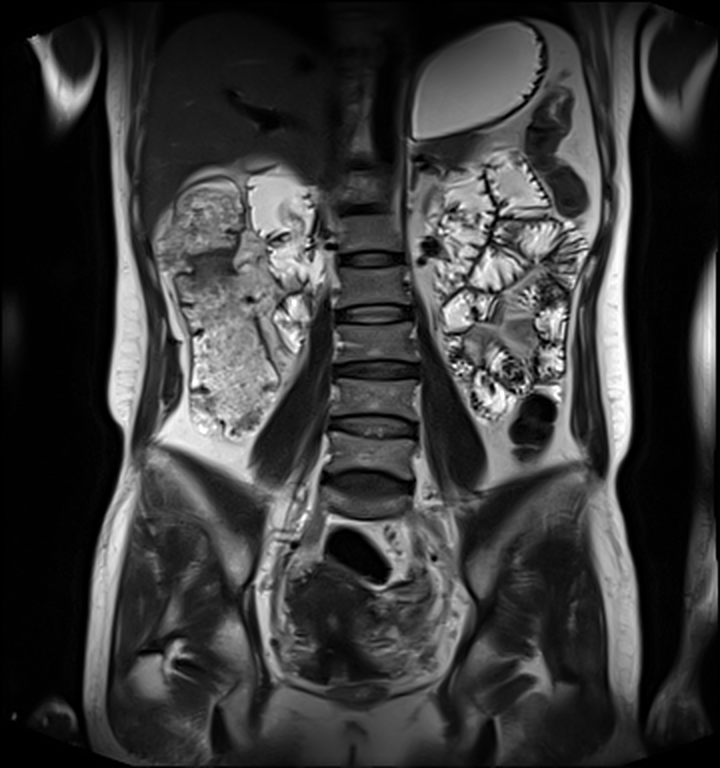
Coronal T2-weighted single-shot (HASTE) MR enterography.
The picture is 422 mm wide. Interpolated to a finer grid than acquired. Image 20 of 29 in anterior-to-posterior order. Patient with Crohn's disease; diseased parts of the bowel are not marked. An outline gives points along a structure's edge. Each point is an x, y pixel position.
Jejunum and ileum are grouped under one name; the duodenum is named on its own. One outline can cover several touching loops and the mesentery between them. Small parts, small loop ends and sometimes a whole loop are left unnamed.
This slice shows the stomach on the left side, the duodenum on the right side, the small bowel on both sides, the ascending colon on the right side, the descending colon on the left side, the sigmoid colon and the rectum.
Stomach: outline (504, 18) (525, 20) (545, 38) (547, 69) (533, 97) (517, 113) (485, 131) (431, 143) (412, 141) (406, 131) (406, 110) (422, 62) (442, 44) (480, 24).
Duodenum: outline (266, 164) (285, 164) (293, 170) (311, 188) (317, 206) (311, 237) (315, 251) (323, 258) (325, 279) (313, 300) (313, 313) (305, 291) (290, 291) (276, 303) (278, 288) (266, 269) (264, 242) (246, 221) (246, 174) (250, 168).
The small bowel appears in 2 parts: outline (290, 292) (305, 292) (313, 314) (313, 329) (297, 355) (290, 355) (282, 347) (278, 332) (272, 327) (272, 310); outline (502, 148) (527, 160) (549, 194) (553, 213) (575, 224) (587, 240) (589, 257) (571, 300) (569, 361) (561, 399) (534, 387) (511, 411) (495, 421) (484, 421) (470, 407) (466, 384) (448, 365) (440, 329) (442, 298) (434, 287) (436, 262) (442, 255) (436, 230) (444, 195) (440, 186) (446, 172) (481, 164) (490, 152), not counting the area inside outline (498, 154) (503, 154) (503, 155) (501, 156) (501, 159) (497, 162) (497, 167) (494, 167) (493, 169) (490, 167) (488, 169) (488, 164) (491, 164) (492, 160), outline (520, 282) (523, 283) (513, 290) (511, 299) (520, 310) (529, 310) (531, 317) (528, 319) (523, 315) (516, 315) (503, 326) (503, 331) (518, 348) (531, 350) (527, 357) (514, 355) (497, 335) (488, 335) (478, 327) (478, 324) (495, 324) (502, 319) (504, 292) and outline (468, 338) (474, 346) (479, 346) (477, 359) (474, 359) (468, 351).
The ascending colon lies at outline (208, 174) (227, 176) (239, 190) (243, 225) (233, 267) (281, 378) (275, 399) (259, 423) (235, 439) (198, 431) (196, 416) (188, 405) (190, 338) (178, 311) (176, 287) (176, 274) (183, 272) (186, 264) (166, 271) (154, 259) (154, 240) (164, 231) (174, 200).
The descending colon lies in 2 separate regions: outline (532, 392) (551, 396) (557, 402) (557, 417) (551, 443) (543, 455) (531, 463) (518, 463) (512, 457) (508, 426) (522, 398); outline (558, 86) (569, 88) (575, 98) (571, 129) (555, 150) (555, 157) (569, 164) (585, 184) (587, 205) (575, 217) (566, 217) (556, 209) (554, 190) (526, 159) (524, 145) (526, 128) (532, 123) (536, 106).
Sigmoid colon: outline (332, 528) (351, 528) (365, 534) (391, 564) (387, 583) (376, 585) (355, 571) (349, 577) (342, 575) (326, 555) (326, 538).
The rectum is seen at outline (340, 686) (383, 688) (389, 697) (383, 701) (342, 701) (326, 697) (328, 690).